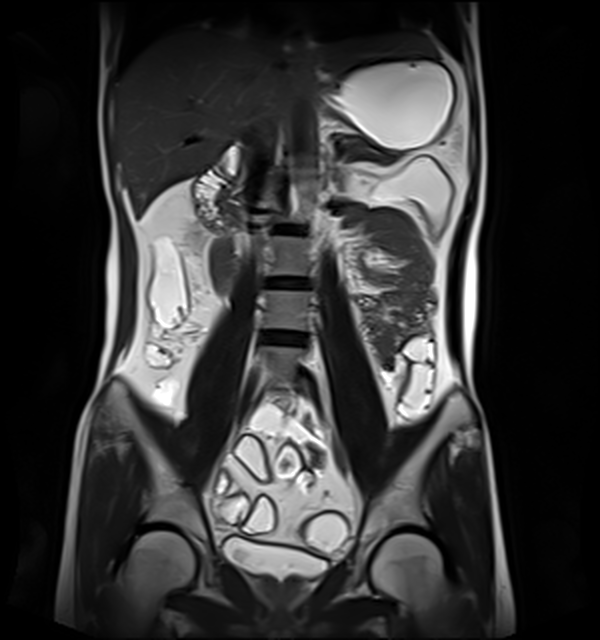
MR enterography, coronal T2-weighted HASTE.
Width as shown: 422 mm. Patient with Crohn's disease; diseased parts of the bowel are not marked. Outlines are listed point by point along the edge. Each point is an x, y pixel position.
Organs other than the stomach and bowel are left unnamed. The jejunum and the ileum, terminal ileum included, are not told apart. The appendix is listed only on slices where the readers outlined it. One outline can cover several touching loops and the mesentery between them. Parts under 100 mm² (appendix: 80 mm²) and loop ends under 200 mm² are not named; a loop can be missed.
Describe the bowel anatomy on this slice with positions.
Seen on this image: the stomach to the left of the midline, the duodenum to the right of the midline, the jejunum/ileum on both sides of the midline, the cecum to the right of the midline, the ascending colon to the right of the midline, the transverse colon to the left of the midline, the descending colon to the left of the midline and the sigmoid colon on both sides of the midline.
The stomach occupies outline (396, 58) (437, 60) (451, 70) (457, 86) (455, 109) (447, 131) (435, 143) (405, 153) (378, 147) (334, 117) (322, 101) (322, 94) (346, 70).
Duodenum: outline (230, 144) (237, 144) (241, 148) (241, 173) (235, 180) (235, 197) (239, 200) (239, 205) (236, 207) (224, 203) (223, 213) (226, 218) (243, 228) (243, 257) (238, 257) (234, 251) (234, 240) (231, 237) (214, 233) (198, 221) (190, 197) (190, 184) (194, 178) (215, 164) (224, 148).
Jejunum/ileum, 6 separate parts: outline (162, 378) (175, 378) (179, 384) (169, 405) (160, 405) (152, 397) (156, 382); outline (216, 236) (229, 240) (239, 258) (229, 282) (227, 297) (223, 299) (214, 295) (208, 271) (210, 242); outline (220, 468) (227, 468) (233, 483) (251, 498) (249, 511) (237, 527) (218, 521) (210, 509) (210, 500) (214, 495) (212, 488); outline (268, 400) (275, 402) (285, 412) (283, 427) (273, 437) (248, 429) (248, 420) (254, 410); outline (300, 424) (319, 428) (327, 446) (327, 465) (309, 493) (302, 493) (291, 481) (274, 477) (272, 471) (278, 448); outline (334, 194) (345, 194) (370, 208) (393, 206) (403, 210) (417, 224) (435, 260) (433, 289) (437, 309) (429, 329) (412, 333) (401, 344) (401, 355) (407, 360) (407, 375) (397, 391) (390, 391) (382, 383) (378, 362) (360, 333) (362, 314) (352, 301) (352, 294) (356, 292) (373, 294) (376, 291) (373, 287) (358, 285) (350, 269) (352, 248) (365, 246) (368, 236) (361, 225) (344, 231) (338, 220) (330, 217) (324, 202).
The cecum is seen at outline (148, 342) (153, 342) (160, 348) (169, 348) (177, 352) (179, 356) (177, 365) (171, 369) (148, 367) (146, 363) (146, 344).
Ascending colon: outline (158, 238) (169, 238) (179, 250) (191, 292) (189, 315) (163, 339) (154, 339) (150, 335) (150, 314) (144, 299) (152, 265) (152, 246).
The transverse colon is seen at outline (416, 156) (431, 156) (443, 166) (447, 177) (441, 189) (424, 199) (417, 209) (411, 203) (370, 205) (370, 184) (393, 174).
The descending colon lies in 2 separate regions: outline (424, 330) (431, 330) (435, 338) (437, 357) (433, 391) (427, 409) (406, 421) (396, 413) (396, 396) (410, 369) (410, 362) (402, 353) (402, 344) (412, 334); outline (448, 174) (455, 186) (449, 223) (441, 239) (432, 243) (418, 206) (442, 189).
The sigmoid colon lies in 3 separate regions: outline (242, 434) (255, 434) (265, 444) (273, 472) (271, 483) (258, 483) (234, 457) (232, 448); outline (258, 494) (267, 494) (273, 498) (279, 518) (277, 527) (275, 531) (265, 535) (244, 535) (238, 526) (246, 519); outline (322, 510) (339, 510) (347, 516) (351, 524) (349, 539) (333, 553) (314, 551) (298, 537) (296, 531) (308, 516).